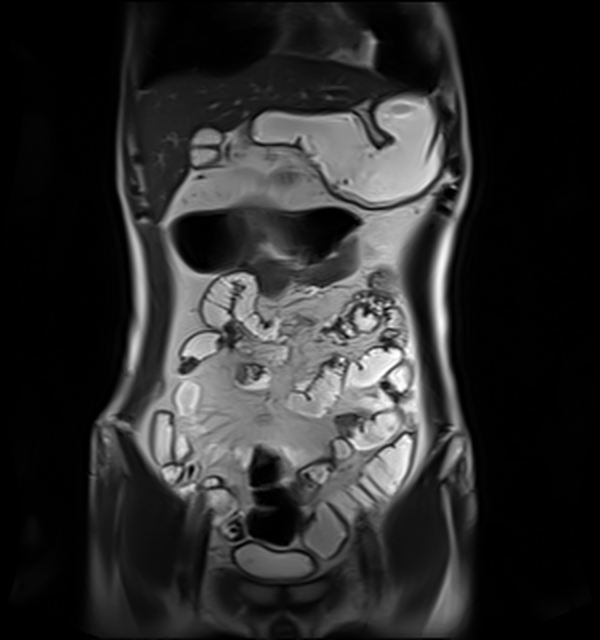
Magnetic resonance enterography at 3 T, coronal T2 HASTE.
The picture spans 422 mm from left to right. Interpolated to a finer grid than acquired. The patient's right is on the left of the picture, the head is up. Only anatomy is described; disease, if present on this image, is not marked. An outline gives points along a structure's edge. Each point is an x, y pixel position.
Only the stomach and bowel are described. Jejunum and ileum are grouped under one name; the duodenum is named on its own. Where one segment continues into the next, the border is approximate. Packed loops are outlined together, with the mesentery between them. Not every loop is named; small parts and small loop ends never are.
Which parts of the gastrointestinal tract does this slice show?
This slice shows the stomach, the jejunum/ileum on both sides of the midline, the transverse colon on both sides of the midline, the descending colon to the left of the midline and the sigmoid colon.
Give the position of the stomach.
Outline 406,90 423,92 435,102 447,138 447,157 441,177 425,195 409,203 364,209 342,201 326,189 318,172 299,149 285,145 256,145 248,137 250,118 268,106 310,112 340,108 355,110 371,130 370,106 382,96.
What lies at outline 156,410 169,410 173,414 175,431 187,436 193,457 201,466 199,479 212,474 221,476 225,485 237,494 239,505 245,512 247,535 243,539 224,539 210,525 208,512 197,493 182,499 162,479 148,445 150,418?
Jejunum/ileum.
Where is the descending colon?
Outline 412,428 417,430 413,467 397,493 378,503 366,491 358,472 378,448.
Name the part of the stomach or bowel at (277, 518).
Sigmoid colon.
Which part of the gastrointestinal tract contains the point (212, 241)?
Transverse colon.